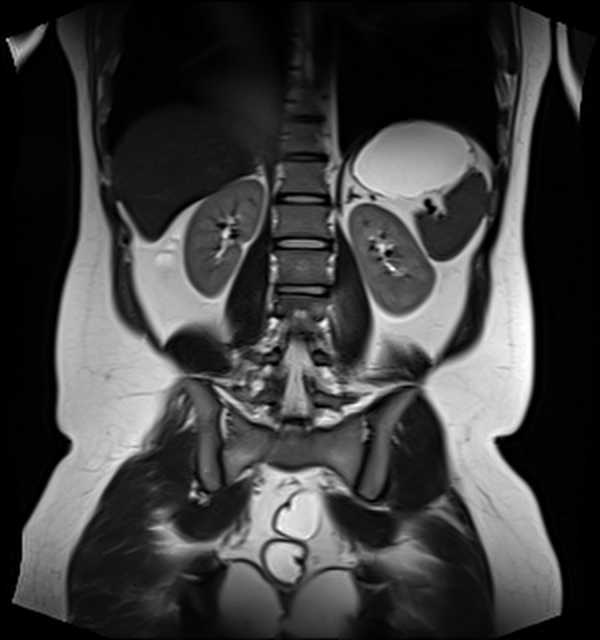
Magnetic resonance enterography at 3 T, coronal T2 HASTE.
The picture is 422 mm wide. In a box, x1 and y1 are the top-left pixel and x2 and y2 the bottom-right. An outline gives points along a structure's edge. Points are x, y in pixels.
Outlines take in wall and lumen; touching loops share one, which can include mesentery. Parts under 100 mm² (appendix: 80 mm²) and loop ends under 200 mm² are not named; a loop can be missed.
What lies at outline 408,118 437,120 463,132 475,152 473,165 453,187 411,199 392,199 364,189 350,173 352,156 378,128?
Stomach.
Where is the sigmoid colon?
Box x1=290 y1=488 x2=321 y2=505.
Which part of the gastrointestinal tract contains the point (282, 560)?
Rectum.
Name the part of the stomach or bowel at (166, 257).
Ascending colon.
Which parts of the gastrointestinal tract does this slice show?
This slice shows the stomach on the patient's left, the ascending colon on the patient's right, the sigmoid colon and the rectum.